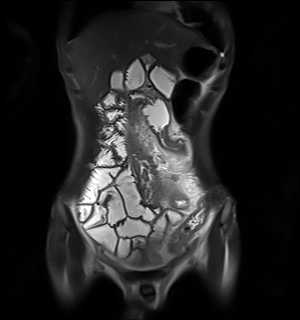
Magnetic resonance enterography at 3 T, coronal T2 HASTE: 7 slices, ordered from front to back.
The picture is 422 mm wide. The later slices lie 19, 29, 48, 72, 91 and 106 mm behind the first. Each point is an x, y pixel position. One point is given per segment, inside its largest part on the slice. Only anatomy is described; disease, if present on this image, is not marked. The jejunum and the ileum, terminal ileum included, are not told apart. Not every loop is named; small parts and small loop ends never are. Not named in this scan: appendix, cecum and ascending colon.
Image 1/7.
Stomach (162, 78), small intestine (90, 194), transverse colon (186, 90), sigmoid colon (183, 233).
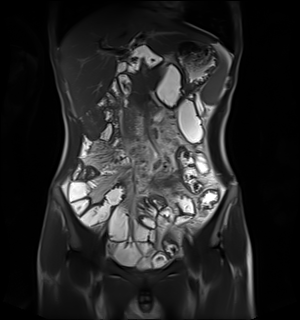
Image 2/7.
Stomach (196, 61), small intestine (74, 186), transverse colon (188, 163), descending colon (213, 196), sigmoid colon (171, 247).
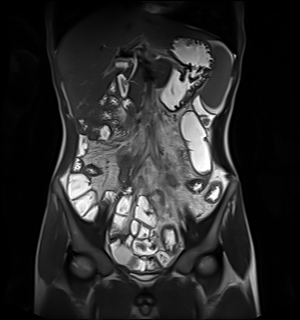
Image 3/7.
Stomach (195, 55), small intestine (75, 193), transverse colon (200, 155), descending colon (207, 118), sigmoid colon (169, 242).
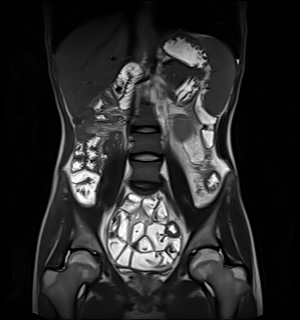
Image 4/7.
Stomach (187, 50), duodenum (124, 85), small intestine (121, 233), transverse colon (192, 145), descending colon (212, 178), sigmoid colon (172, 229).
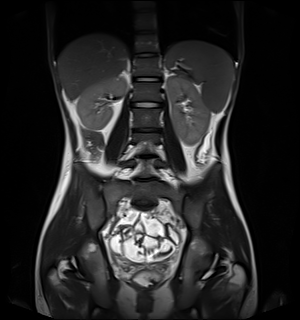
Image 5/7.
Small intestine (115, 239), descending colon (201, 154), sigmoid colon (170, 232), rectum (145, 279).
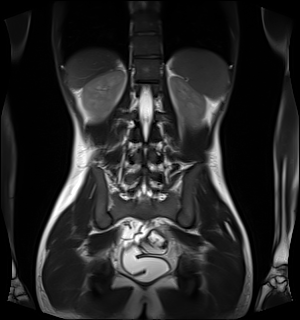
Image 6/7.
Small intestine (126, 234), sigmoid colon (155, 237), rectum (145, 263).
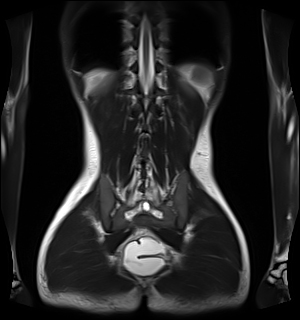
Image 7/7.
Rectum (142, 257).
Course from stomach to rectum: stomach on images 1, 2, 3 and 4; duodenum on image 4; small intestine on images 1, 2, 3, 4, 5 and 6; transverse colon on images 1, 2, 3 and 4; descending colon on images 2, 3, 4 and 5; sigmoid colon on images 1, 2, 3, 4, 5 and 6; rectum on images 5, 6 and 7.